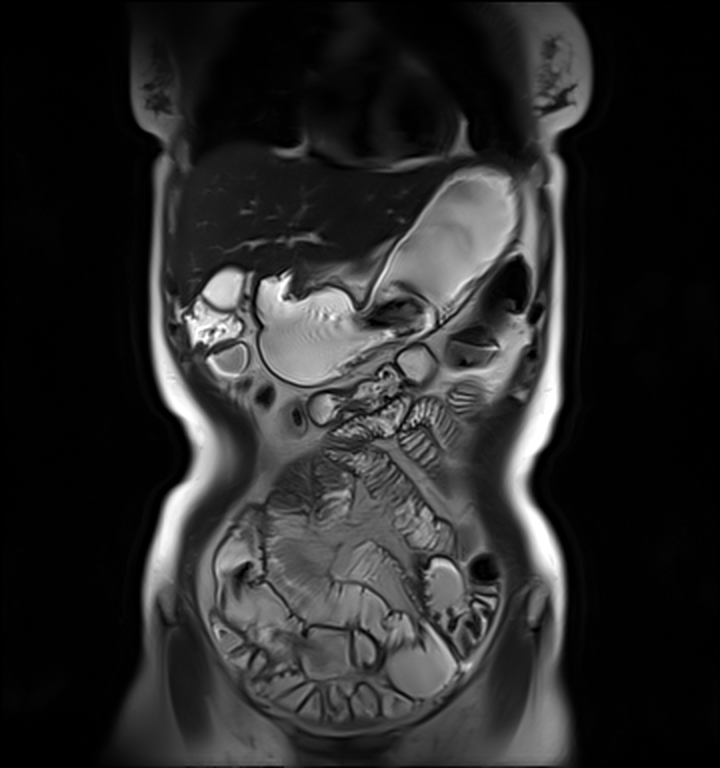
Bowel MRI (enterography), T2-weighted, coronal plane.
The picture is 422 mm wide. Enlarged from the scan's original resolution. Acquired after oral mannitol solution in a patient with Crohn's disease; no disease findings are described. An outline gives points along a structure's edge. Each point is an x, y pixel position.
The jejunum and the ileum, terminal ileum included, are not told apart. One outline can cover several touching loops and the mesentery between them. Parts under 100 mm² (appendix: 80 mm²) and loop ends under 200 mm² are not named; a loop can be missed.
This slice shows the stomach on both sides, the small intestine on both sides, the transverse colon on both sides, the descending colon on the left side and the sigmoid colon on the left side.
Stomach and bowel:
- Stomach: outline 470,160 507,168 517,176 525,206 515,249 495,264 477,293 437,333 380,355 329,385 300,389 276,381 256,351 256,316 250,299 256,274 291,262 303,268 304,288 328,280 339,282 359,304 378,264 420,213 434,186 456,166
- Small intestine: outline 462,380 475,382 483,390 485,401 469,416 463,431 445,446 441,471 453,486 449,495 440,491 417,461 410,463 398,451 393,437 373,442 409,474 433,511 455,530 457,549 448,555 445,551 406,545 392,512 368,495 368,486 358,477 357,501 347,521 335,529 308,531 307,539 297,550 305,571 321,580 346,571 346,562 358,542 385,546 405,568 425,615 437,624 453,648 453,659 459,660 457,677 435,697 414,705 415,713 401,719 381,713 360,719 354,713 345,721 334,723 327,717 306,717 252,699 240,678 206,643 206,638 214,633 210,615 214,609 214,588 208,560 232,510 261,498 286,464 319,452 318,444 324,434 340,422 377,412 404,394 445,396
- Transverse colon: outline 194,294 214,310 239,312 245,326 243,339 249,344 247,369 257,376 258,384 269,380 277,388 273,411 262,413 254,405 257,385 238,389 233,383 216,381 208,375 204,354 192,349 182,325 182,312 190,307; outline 420,340 437,356 435,381 419,389 408,387 403,395 377,411 345,421 340,419 335,425 325,427 316,427 308,419 307,431 301,437 290,439 286,435 280,423 280,408 284,402 293,398 305,410 306,398 312,392 351,386 356,380 375,372 380,364 393,362 402,348; outline 516,254 525,254 533,274 527,309 509,318 501,330 503,337 497,355 489,363 469,371 446,369 440,355 444,338 466,321 480,286 496,264
- Descending colon: outline 478,554 493,556 495,565 499,568 497,581 468,579 468,562
- Sigmoid colon: outline 436,552 457,564 464,590 469,592 474,582 499,584 499,609 491,633 467,659 456,653 438,624 424,611 418,589 420,578 412,556 421,554 421,563 425,564 426,558